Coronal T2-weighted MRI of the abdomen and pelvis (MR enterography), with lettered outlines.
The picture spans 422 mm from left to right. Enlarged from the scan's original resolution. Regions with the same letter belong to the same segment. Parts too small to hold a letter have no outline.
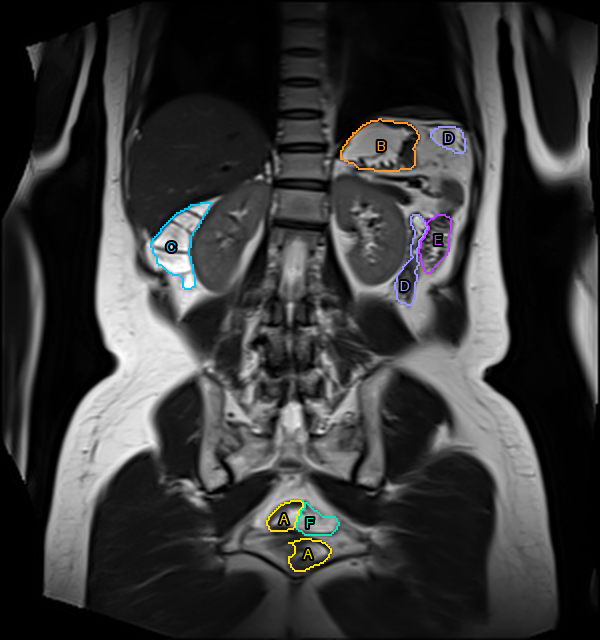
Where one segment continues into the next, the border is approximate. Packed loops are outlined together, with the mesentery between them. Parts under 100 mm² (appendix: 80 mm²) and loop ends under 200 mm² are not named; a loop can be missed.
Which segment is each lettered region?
A: rectum
B: stomach
C: ascending colon
D: descending colon
E: small intestine (jejunum and ileum)
F: sigmoid colon